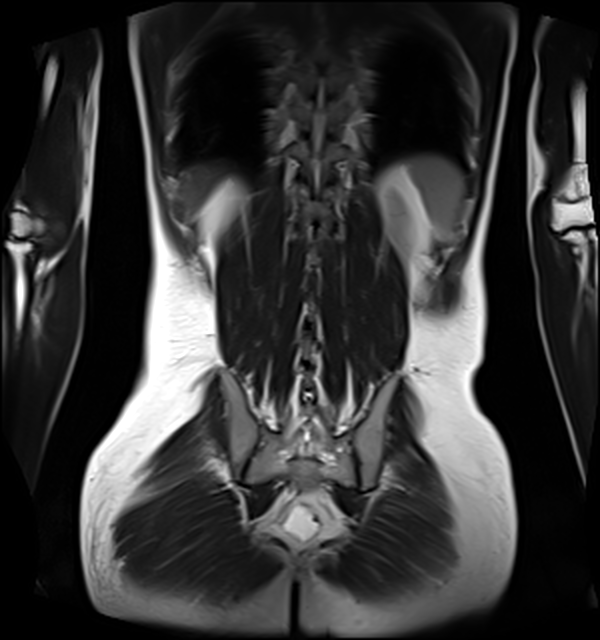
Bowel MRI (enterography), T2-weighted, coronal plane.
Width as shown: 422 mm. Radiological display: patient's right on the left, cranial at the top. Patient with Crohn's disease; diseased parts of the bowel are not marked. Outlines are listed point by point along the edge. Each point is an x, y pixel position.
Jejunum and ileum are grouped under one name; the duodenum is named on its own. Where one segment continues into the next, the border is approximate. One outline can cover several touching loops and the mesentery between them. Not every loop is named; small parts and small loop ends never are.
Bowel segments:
- Rectum: outline (296, 502) (313, 506) (321, 520) (319, 533) (307, 543) (292, 539) (280, 527) (284, 514)